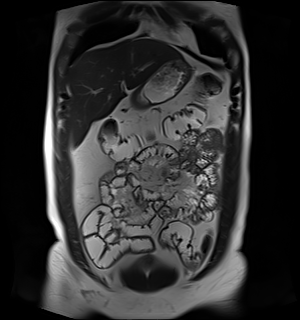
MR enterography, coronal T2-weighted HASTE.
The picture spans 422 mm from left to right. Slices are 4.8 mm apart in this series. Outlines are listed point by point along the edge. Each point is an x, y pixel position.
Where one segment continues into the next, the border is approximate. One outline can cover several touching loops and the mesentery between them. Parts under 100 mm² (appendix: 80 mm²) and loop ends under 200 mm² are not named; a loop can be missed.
Seen on this image: the stomach, the small bowel on both sides of the midline, the transverse colon on both sides of the midline and the sigmoid colon.
Stomach: outline 180,58 186,61 193,70 190,79 182,89 174,97 165,102 151,105 142,110 134,107 130,102 133,92 151,74 162,66.
Small bowel: outline 208,128 218,129 223,137 223,147 216,161 218,163 218,168 216,171 218,178 216,184 210,190 217,196 217,205 213,218 210,221 201,221 196,224 178,219 166,218 161,227 151,235 155,246 153,251 125,253 107,268 98,268 95,266 84,247 80,226 85,216 101,202 98,186 99,179 107,172 113,172 116,163 132,159 147,146 155,143 167,144 178,150 183,145 181,136 186,132 189,130 198,130 201,133, minus the area inside outline 163,160 167,162 167,167 163,173 164,181 166,183 174,182 180,177 181,173 183,172 193,178 193,181 196,186 196,191 199,195 199,199 192,195 188,195 186,197 186,202 183,206 178,206 174,208 173,205 179,198 178,192 176,191 170,197 164,199 160,192 145,188 141,185 140,180 136,176 134,172 140,171 143,164 145,163 149,166 157,168 161,165 and outline 126,188 131,189 131,195 136,203 145,203 144,211 148,215 146,222 142,224 129,223 124,219 127,214 127,209 123,203 116,198 116,196 121,189.
The transverse colon lies in 3 separate regions: outline 108,118 113,118 117,122 118,133 123,138 131,134 142,137 144,144 140,151 132,158 116,162 102,151 97,140 97,135 102,123; outline 192,102 200,102 206,109 206,118 202,125 198,129 189,129 178,139 166,137 161,129 163,119 168,115 179,111 188,103; outline 206,72 210,72 216,75 223,83 221,91 218,94 207,97 201,97 198,88 195,84 195,80 197,76.
The sigmoid colon is seen at outline 172,220 186,222 192,227 193,235 190,243 194,252 200,250 202,239 206,234 209,232 212,234 210,250 202,264 194,271 183,265 175,249 163,248 158,242 158,235 160,231, minus the area inside outline 173,235 174,236 174,237 175,238 176,241 179,243 179,244 178,244 177,245 175,245 174,244 175,243 175,242 174,241 174,240 172,238.